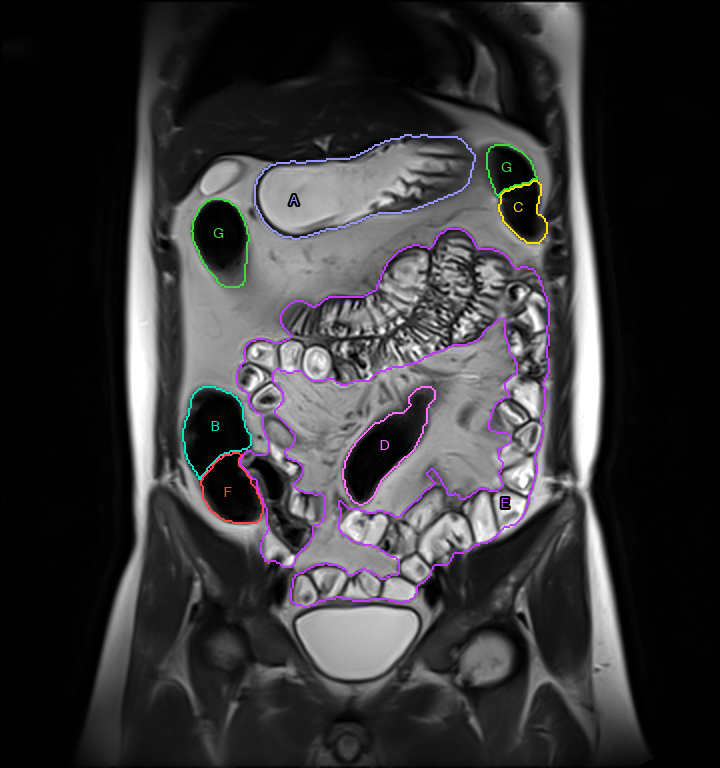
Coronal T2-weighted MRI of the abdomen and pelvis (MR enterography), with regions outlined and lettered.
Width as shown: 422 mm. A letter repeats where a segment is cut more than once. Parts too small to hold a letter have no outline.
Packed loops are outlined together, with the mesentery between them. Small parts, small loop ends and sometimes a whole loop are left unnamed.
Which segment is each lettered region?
A: stomach
B: ascending colon
C: descending colon
D: sigmoid colon
E: small intestine
F: cecum
G: transverse colon